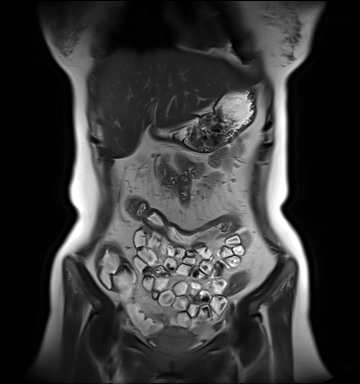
Bowel MRI (enterography), T2-weighted, coronal plane.
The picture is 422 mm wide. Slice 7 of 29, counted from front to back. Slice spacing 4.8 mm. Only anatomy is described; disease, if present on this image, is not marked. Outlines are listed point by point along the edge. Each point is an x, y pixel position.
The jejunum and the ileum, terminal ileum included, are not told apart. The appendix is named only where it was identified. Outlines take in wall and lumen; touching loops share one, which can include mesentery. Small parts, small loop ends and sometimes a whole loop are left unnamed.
Seen on this image: the stomach on both sides of the midline, the small intestine on both sides of the midline, the cecum to the right of the midline, the ascending colon to the right of the midline, the transverse colon on both sides of the midline and the sigmoid colon to the left of the midline.
The stomach is seen at outline 235,89 256,90 256,116 248,127 230,144 226,144 212,152 197,152 176,142 156,142 149,135 148,128 152,124 165,128 193,115 197,114 200,116 211,112 213,105 223,93 227,90.
Small intestine, 5 separate parts: outline 122,257 129,261 137,276 136,282 132,284 132,300 139,303 140,310 144,312 146,317 151,317 153,322 159,320 163,323 163,329 155,335 144,336 140,330 132,324 130,317 123,309 120,294 113,287 112,277 118,273 118,270 122,265 119,263; outline 140,226 145,226 151,231 157,232 169,243 182,246 186,250 191,249 196,244 204,244 215,257 227,237 232,234 239,236 244,232 250,235 250,243 244,250 245,254 240,259 240,263 233,268 224,267 221,270 220,276 228,281 228,285 222,290 222,294 227,297 227,302 225,309 216,321 203,320 191,329 170,323 170,318 180,311 171,306 161,306 152,298 151,294 145,290 145,287 141,282 143,276 133,261 136,249 133,245 132,235, minus the area inside outline 157,251 161,255 162,255 163,256 165,256 165,257 163,259 160,256 159,256 159,254 157,252, outline 196,252 197,252 197,253 200,257 200,261 197,264 195,263 196,262 196,260 197,259 197,255 195,253, outline 172,274 173,275 176,274 178,276 181,276 183,278 185,278 187,280 192,280 191,281 188,281 184,279 177,280 171,285 169,288 167,288 166,285 169,281 169,279 167,277 169,277 and outline 208,276 208,277 210,279 211,279 209,281 208,281 203,286 198,281 200,281 201,280 204,280; outline 182,155 189,162 195,162 198,165 201,164 204,168 201,175 191,178 191,188 186,207 182,204 181,193 178,194 174,188 170,188 158,180 158,166 164,161 168,163 179,175 183,173 174,160 176,156 180,157; outline 211,173 219,174 221,177 209,188 207,194 203,196 200,190 201,183 205,177; outline 239,142 243,144 243,147 234,155 230,161 230,165 226,169 222,166 221,161 218,166 213,166 207,163 208,158 215,151 227,148 230,151.
The cecum occupies outline 98,262 118,262 119,264 117,271 111,275 111,290 103,286 96,275 95,266.
The ascending colon is seen at outline 107,242 111,242 121,251 121,260 115,262 98,261 96,263 95,260 97,255.
The transverse colon lies at outline 132,195 145,198 152,208 159,210 169,221 175,223 183,230 193,230 225,214 237,215 241,226 235,231 225,234 223,237 206,243 196,243 192,246 178,245 169,241 157,231 147,227 141,221 137,221 126,212 124,209 125,200.
The sigmoid colon is seen at outline 241,271 248,274 248,283 236,294 225,295 223,290 229,285 229,277 233,273.